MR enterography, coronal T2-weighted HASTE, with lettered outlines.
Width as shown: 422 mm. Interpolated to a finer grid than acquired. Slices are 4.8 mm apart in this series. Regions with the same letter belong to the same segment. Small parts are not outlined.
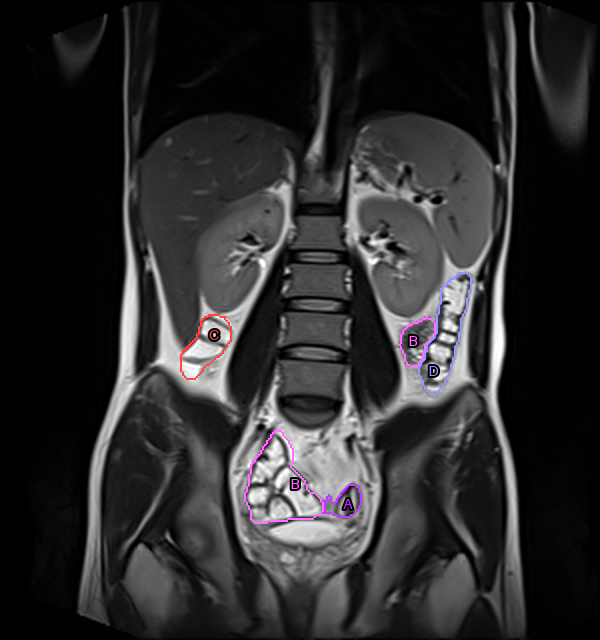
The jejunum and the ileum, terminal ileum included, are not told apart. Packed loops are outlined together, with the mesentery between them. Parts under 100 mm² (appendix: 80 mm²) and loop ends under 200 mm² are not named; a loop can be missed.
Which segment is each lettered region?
A: sigmoid colon
B: small intestine (jejunum and ileum)
C: ascending colon
D: descending colon